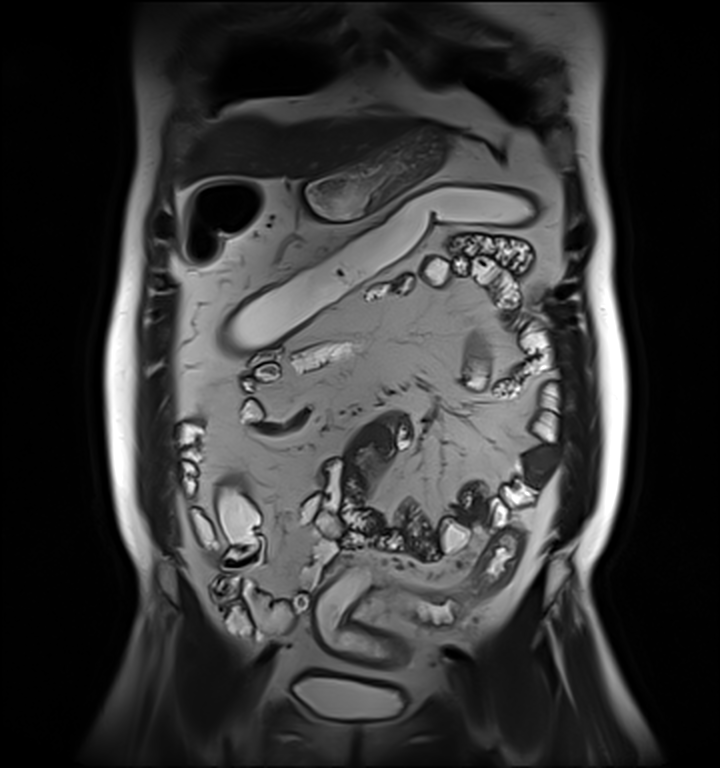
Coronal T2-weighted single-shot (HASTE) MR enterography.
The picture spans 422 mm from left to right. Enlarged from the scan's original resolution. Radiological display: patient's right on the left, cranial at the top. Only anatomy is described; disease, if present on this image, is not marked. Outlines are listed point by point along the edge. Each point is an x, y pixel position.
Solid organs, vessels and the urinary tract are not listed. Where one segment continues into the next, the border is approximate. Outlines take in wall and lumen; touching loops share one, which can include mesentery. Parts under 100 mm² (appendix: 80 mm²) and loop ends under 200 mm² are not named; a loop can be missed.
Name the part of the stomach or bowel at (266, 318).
Transverse colon.
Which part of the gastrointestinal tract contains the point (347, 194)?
Stomach.
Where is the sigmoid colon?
Outline (506, 526) (519, 526) (529, 534) (511, 581) (470, 609) (455, 627) (428, 629) (367, 591) (347, 612) (354, 624) (401, 636) (411, 648) (407, 665) (399, 669) (370, 669) (338, 659) (316, 643) (310, 623) (314, 596) (342, 570) (369, 564) (422, 588) (449, 588) (468, 579) (490, 536).
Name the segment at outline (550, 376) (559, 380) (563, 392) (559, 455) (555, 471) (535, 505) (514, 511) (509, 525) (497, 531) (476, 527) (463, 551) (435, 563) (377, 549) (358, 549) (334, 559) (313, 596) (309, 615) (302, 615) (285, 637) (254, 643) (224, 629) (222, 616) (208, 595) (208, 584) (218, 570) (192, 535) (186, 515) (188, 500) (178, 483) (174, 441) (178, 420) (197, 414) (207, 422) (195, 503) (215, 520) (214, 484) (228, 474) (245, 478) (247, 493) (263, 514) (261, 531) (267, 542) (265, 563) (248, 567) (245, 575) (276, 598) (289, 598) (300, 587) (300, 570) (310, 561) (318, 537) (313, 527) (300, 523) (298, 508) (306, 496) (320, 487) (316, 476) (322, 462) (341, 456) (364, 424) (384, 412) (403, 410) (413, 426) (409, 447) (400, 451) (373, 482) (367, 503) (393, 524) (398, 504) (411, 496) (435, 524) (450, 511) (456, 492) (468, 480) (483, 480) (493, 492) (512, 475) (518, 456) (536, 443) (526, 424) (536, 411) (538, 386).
Jejunum/ileum.
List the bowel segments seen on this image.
The slice passes through the stomach on both sides of the midline, the jejunum/ileum on both sides of the midline, the transverse colon on both sides of the midline and the sigmoid colon on both sides of the midline.